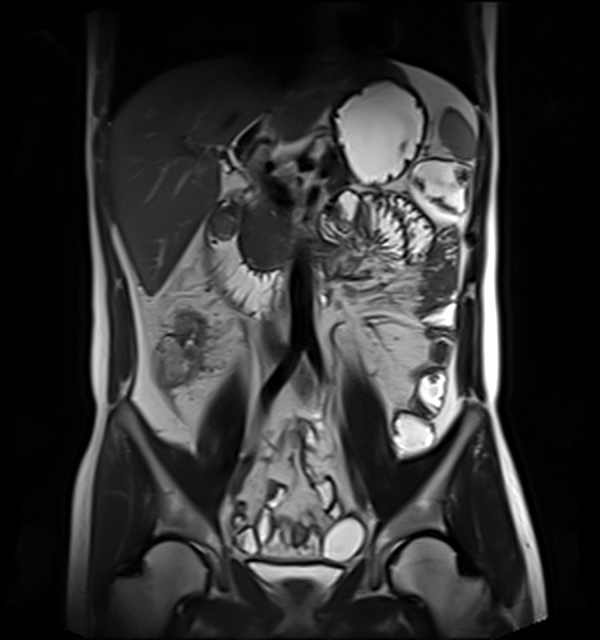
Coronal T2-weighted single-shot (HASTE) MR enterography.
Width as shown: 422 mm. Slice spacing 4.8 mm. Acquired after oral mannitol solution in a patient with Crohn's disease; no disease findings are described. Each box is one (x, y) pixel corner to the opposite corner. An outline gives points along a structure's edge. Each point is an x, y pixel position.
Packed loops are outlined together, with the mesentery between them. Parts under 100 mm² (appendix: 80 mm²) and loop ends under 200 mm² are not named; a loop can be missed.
The stomach lies in 2 separate regions: outline 228,202 235,204 237,208 237,233 235,237 224,241 214,235 212,222; box (330, 78) to (429, 187).
The duodenum lies in 2 separate regions: outline 238,190 247,190 245,205 239,208 239,247 243,257 260,270 285,270 287,295 279,311 265,319 254,319 232,309 214,287 206,267 206,224 218,202, excluding the area inside outline 228,202 235,204 237,208 237,233 235,237 224,241 214,235 212,222; box (312, 196) to (353, 267).
The jejunum/ileum lies in 2 separate regions: outline 270,480 287,486 287,497 275,510 278,516 294,522 311,520 319,528 319,547 315,557 272,559 248,555 234,545 230,529 234,508 243,502 247,521 253,522 264,503; outline 346,188 356,192 393,190 407,194 434,224 455,224 459,230 459,265 453,294 457,302 457,327 451,332 453,345 445,368 445,399 433,419 410,407 416,385 412,372 430,363 430,340 414,315 420,299 418,288 422,268 401,261 384,261 375,251 358,253 344,247 354,231 354,218 338,201 338,194.
Cecum: outline 154,340 178,354 203,354 199,371 185,383 178,385 169,397 160,391 152,375.
The ascending colon lies at box (158, 310) to (205, 355).
Transverse colon: box (406, 156) to (473, 225).
The sigmoid colon lies in 2 separate regions: outline 298,416 311,420 311,425 317,432 315,447 305,452 313,464 315,475 331,476 345,511 355,512 367,526 367,539 363,549 345,563 328,561 318,553 320,534 328,529 332,520 324,513 316,492 300,469 302,442 294,433; box (392, 410) to (435, 455).